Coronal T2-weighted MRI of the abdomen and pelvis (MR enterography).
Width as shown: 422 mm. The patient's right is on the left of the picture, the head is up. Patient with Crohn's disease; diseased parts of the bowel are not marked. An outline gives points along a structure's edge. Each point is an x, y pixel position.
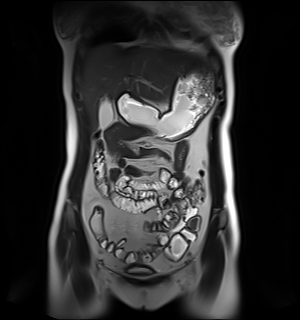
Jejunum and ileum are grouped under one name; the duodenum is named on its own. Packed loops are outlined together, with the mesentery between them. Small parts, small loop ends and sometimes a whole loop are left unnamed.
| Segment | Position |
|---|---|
| stomach | outline 205,64 210,66 215,75 213,86 214,103 189,135 175,141 155,138 148,130 140,126 128,124 118,115 115,101 124,92 129,92 133,96 151,104 161,113 165,112 169,108 170,97 176,79 195,69 203,70 |
| small intestine | outline 96,205 100,206 103,209 103,227 108,240 116,243 122,238 125,238 126,241 122,245 122,247 126,252 141,251 146,249 148,245 163,246 166,244 156,257 149,262 139,261 130,264 125,263 122,260 117,258 111,252 107,252 99,245 89,226 89,218 92,213 93,208; outline 116,122 147,131 147,134 136,139 123,141 130,149 135,151 136,148 140,146 143,147 145,144 143,142 144,142 149,145 150,148 157,148 166,153 170,158 167,159 158,155 144,158 125,157 126,165 132,165 143,172 152,173 149,175 146,174 134,178 140,182 150,183 158,181 159,170 161,167 166,168 171,173 173,173 175,171 173,167 174,150 176,144 181,140 187,140 188,142 189,149 185,159 183,172 190,179 189,186 192,186 196,180 199,180 201,195 195,204 196,206 191,207 191,199 188,196 183,198 186,201 186,208 182,210 183,213 181,212 179,214 177,224 169,230 148,232 143,229 143,225 146,221 150,223 160,219 154,208 151,208 144,213 132,213 116,207 110,200 110,186 112,190 114,183 109,177 109,170 115,167 118,168 119,166 116,162 116,158 108,153 106,141 103,139 104,131, minus the area inside outline 164,187 166,187 170,191 171,191 171,193 170,194 167,193 159,194 158,191 |
| transverse colon | outline 98,129 101,130 100,137 104,141 104,163 106,169 106,177 109,183 109,198 102,196 96,189 94,183 92,163 94,159 96,141 93,139 93,134; outline 164,231 168,231 169,238 167,243 163,245 150,245 157,243 158,233; outline 185,197 188,197 190,199 190,207 197,207 198,211 196,214 192,215 185,222 185,225 178,231 171,229 178,224 180,220 180,214 183,212 184,209 187,208 187,201 184,199; outline 201,169 203,170 203,173 204,174 204,175 203,176 204,201 203,201 203,198 202,197 202,187 201,186 201,183 200,182 200,170 |
| sigmoid colon | outline 195,215 199,215 201,217 200,228 197,232 196,239 189,244 187,250 178,261 168,259 163,252 164,247 168,244 173,234 183,228 187,221 |